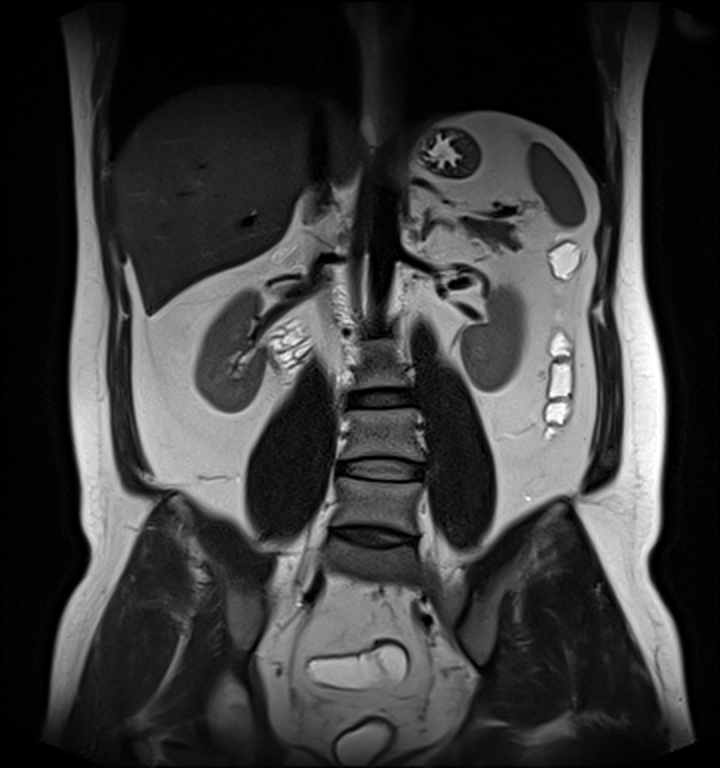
Coronal T2-weighted single-shot (HASTE) MR enterography.
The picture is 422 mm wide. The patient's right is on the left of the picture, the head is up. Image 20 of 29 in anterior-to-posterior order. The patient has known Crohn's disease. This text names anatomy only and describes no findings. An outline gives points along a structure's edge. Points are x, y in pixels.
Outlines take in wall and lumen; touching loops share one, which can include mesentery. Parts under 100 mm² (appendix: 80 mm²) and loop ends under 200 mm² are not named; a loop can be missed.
This slice shows the stomach to the left of the midline, the duodenum to the right of the midline, the descending colon to the left of the midline, the sigmoid colon and the rectum.
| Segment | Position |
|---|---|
| stomach | outline 448,126 465,130 481,150 479,167 463,179 440,177 428,171 416,155 424,134 |
| duodenum | outline 288,314 301,320 311,340 307,361 293,373 284,371 274,361 268,345 270,328 |
| descending colon | outline 558,328 565,330 575,348 573,413 551,441 544,441 542,408 546,403 550,363 546,344 550,334; outline 558,238 573,238 581,246 581,265 563,283 552,277 546,261 548,248 |
| sigmoid colon | outline 372,644 399,672 401,681 357,691 332,689 314,683 304,671 306,660 312,656 349,654 |
| rectum | outline 366,716 387,718 397,730 395,741 367,767 344,767 332,755 332,742 342,730; outline 380,638 397,640 407,648 409,671 403,679 382,652 374,647 374,642 |